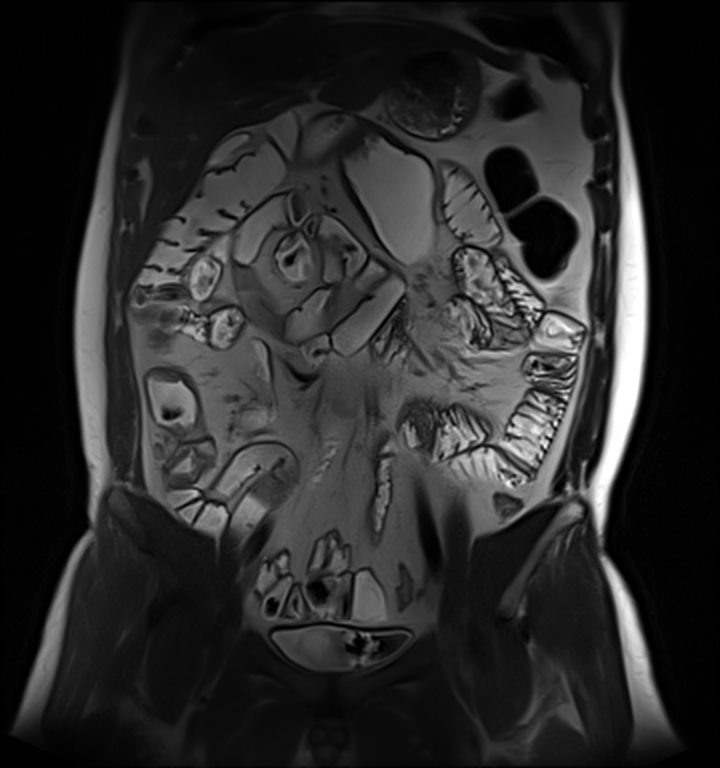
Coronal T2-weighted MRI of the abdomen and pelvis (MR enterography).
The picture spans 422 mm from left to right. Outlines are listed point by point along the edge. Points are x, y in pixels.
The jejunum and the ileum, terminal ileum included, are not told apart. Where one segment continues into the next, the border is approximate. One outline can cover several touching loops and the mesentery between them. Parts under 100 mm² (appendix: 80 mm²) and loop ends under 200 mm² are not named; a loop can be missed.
This slice shows the stomach, the duodenum, the small intestine on both sides of the midline, the ascending colon on the patient's right, the transverse colon on both sides of the midline, the descending colon on the patient's left and the sigmoid colon on the patient's left.
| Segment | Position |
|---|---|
| stomach | outline (362, 118) (383, 126) (421, 152) (435, 168) (439, 180) (435, 206) (437, 239) (429, 257) (415, 265) (400, 265) (378, 245) (346, 195) (336, 170) (326, 167) (332, 152); outline (432, 46) (457, 56) (465, 71) (475, 72) (479, 78) (475, 117) (459, 135) (437, 143) (402, 133) (386, 115) (388, 92) (400, 64) (412, 52) |
| duodenum | outline (324, 110) (343, 110) (357, 114) (361, 119) (331, 152) (325, 167) (298, 167) (292, 161) (298, 124) |
| small intestine | outline (280, 192) (307, 196) (314, 214) (341, 220) (372, 258) (403, 278) (403, 327) (407, 343) (425, 371) (415, 361) (400, 361) (399, 357) (382, 361) (365, 351) (351, 357) (332, 353) (314, 365) (299, 347) (262, 333) (271, 350) (271, 381) (269, 385) (260, 385) (254, 379) (245, 337) (221, 351) (185, 335) (170, 337) (163, 343) (152, 339) (142, 314) (168, 300) (181, 298) (188, 266) (222, 236) (231, 234) (264, 200), not counting the area inside outline (268, 242) (271, 242) (273, 269) (286, 284) (301, 288) (312, 280) (317, 282) (297, 305) (281, 315) (272, 309) (252, 269) and outline (226, 272) (229, 272) (235, 301) (226, 301) (216, 297) (216, 292); outline (258, 402) (269, 406) (269, 421) (261, 437) (283, 442) (293, 450) (299, 462) (297, 481) (269, 510) (265, 525) (257, 533) (230, 527) (219, 535) (208, 535) (182, 523) (164, 501) (164, 480) (152, 451) (156, 436) (201, 426) (217, 444) (215, 467) (201, 480) (205, 484) (246, 439) (250, 428) (242, 410); outline (328, 530) (337, 530) (351, 546) (354, 568) (369, 566) (381, 582) (389, 602) (385, 625) (368, 629) (349, 623) (286, 623) (272, 621) (260, 611) (254, 593) (254, 574) (260, 560) (285, 548) (289, 550) (291, 575) (305, 580) (312, 546); outline (328, 438) (335, 440) (337, 455) (327, 479) (316, 485) (312, 482) (322, 467) (322, 444); outline (442, 160) (451, 160) (471, 174) (501, 226) (501, 249) (541, 294) (547, 307) (579, 318) (587, 326) (587, 335) (579, 352) (573, 397) (535, 479) (508, 489) (493, 479) (458, 477) (449, 467) (428, 461) (423, 453) (402, 447) (391, 466) (393, 497) (383, 533) (372, 541) (366, 523) (366, 510) (374, 491) (372, 460) (376, 446) (396, 431) (398, 412) (404, 402) (427, 398) (440, 406) (461, 404) (491, 422) (491, 439) (495, 442) (502, 437) (508, 416) (528, 387) (520, 371) (525, 347) (470, 355) (460, 328) (448, 317) (446, 304) (456, 291) (448, 256) (458, 240) (438, 217) (440, 180) (436, 166) |
| ascending colon | outline (194, 190) (263, 201) (231, 233) (222, 235) (187, 266) (181, 293) (153, 309) (134, 309) (128, 301) (128, 290) (138, 270) (164, 224); outline (154, 366) (177, 366) (189, 374) (201, 398) (199, 427) (162, 431) (154, 425) (142, 399) (142, 378) |
| transverse colon | outline (276, 134) (287, 134) (293, 140) (287, 175) (277, 193) (258, 199) (196, 189) (206, 170) (231, 166) (244, 152) (255, 150) (260, 142); outline (516, 78) (527, 80) (539, 94) (543, 105) (539, 111) (523, 119) (509, 123) (498, 121) (490, 113) (488, 98) |
| descending colon | outline (506, 146) (527, 154) (539, 180) (539, 193) (559, 200) (579, 222) (579, 241) (567, 267) (553, 281) (540, 281) (528, 271) (520, 242) (508, 231) (486, 185) (484, 158) (492, 150) |
| sigmoid colon | outline (400, 564) (413, 578) (413, 599) (403, 611) (396, 611) (394, 588) (400, 577); outline (494, 492) (507, 492) (521, 498) (523, 507) (515, 515) (502, 519) (492, 503) |